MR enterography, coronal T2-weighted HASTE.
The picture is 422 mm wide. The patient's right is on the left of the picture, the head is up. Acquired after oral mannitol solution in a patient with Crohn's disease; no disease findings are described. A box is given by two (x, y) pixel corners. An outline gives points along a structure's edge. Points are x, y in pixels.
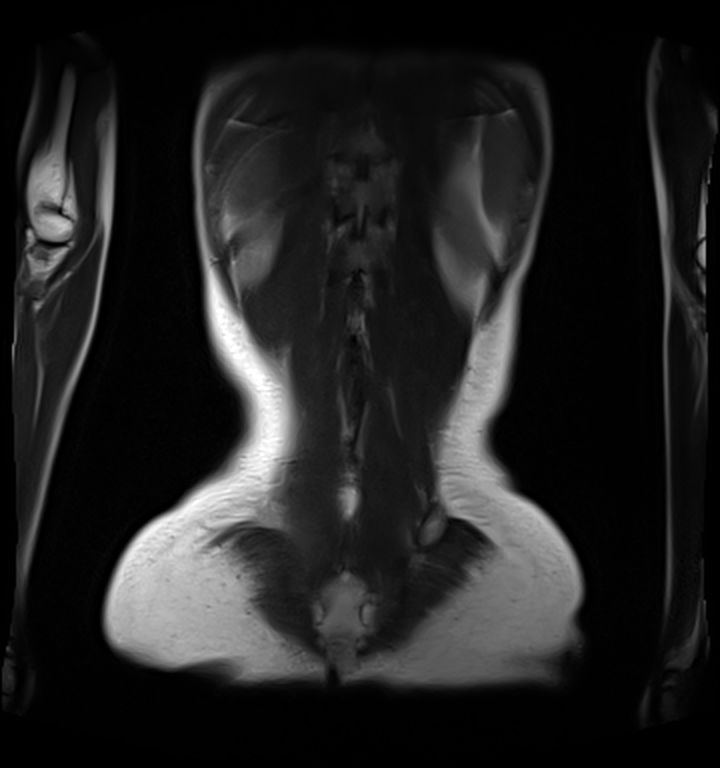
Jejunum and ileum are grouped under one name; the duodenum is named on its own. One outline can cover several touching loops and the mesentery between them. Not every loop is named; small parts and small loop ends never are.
This image shows no part of the stomach, small intestine, colon or rectum.